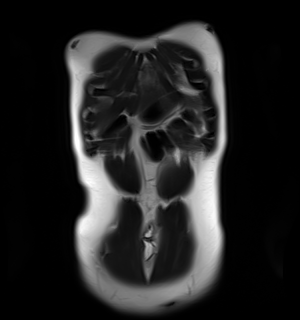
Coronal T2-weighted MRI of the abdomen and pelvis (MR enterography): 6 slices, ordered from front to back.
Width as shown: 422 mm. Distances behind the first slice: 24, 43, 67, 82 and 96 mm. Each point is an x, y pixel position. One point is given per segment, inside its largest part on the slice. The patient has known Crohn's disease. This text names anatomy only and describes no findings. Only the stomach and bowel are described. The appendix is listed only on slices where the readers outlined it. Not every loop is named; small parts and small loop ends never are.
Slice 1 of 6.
Stomach (157, 111), small intestine (149, 251), transverse colon (180, 130).
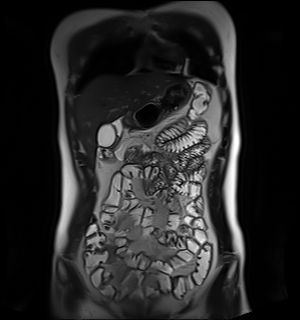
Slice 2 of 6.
Stomach (177, 96), small intestine (187, 219), cecum (96, 243), ascending colon (104, 153), transverse colon (202, 93), sigmoid colon (181, 284).
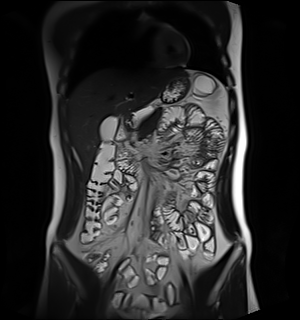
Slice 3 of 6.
Stomach (176, 89), duodenum (122, 134), small intestine (203, 237), cecum (86, 237), ascending colon (103, 167), transverse colon (204, 85), sigmoid colon (209, 247).
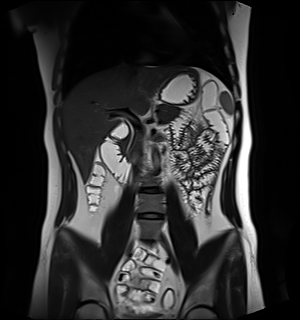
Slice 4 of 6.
Stomach (182, 89), duodenum (110, 152), small intestine (194, 193), ascending colon (93, 189), descending colon (215, 119), sigmoid colon (167, 301).
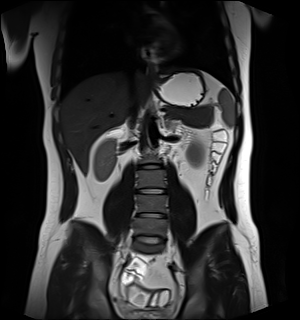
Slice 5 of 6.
Stomach (186, 89), duodenum (119, 133), small intestine (141, 271), descending colon (220, 137), sigmoid colon (137, 295).
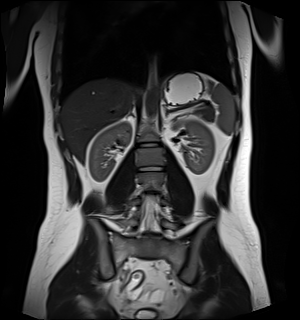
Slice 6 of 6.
Stomach (182, 89), sigmoid colon (133, 287), rectum (147, 313).
Course from stomach to rectum: stomach on slices 1, 2, 3, 4, 5 and 6; duodenum on slices 3, 4 and 5; small intestine on slices 1, 2, 3, 4 and 5; cecum on slices 2 and 3; ascending colon on slices 2, 3 and 4; transverse colon on slices 1, 2 and 3; descending colon on slices 4 and 5; sigmoid colon on slices 2, 3, 4, 5 and 6; rectum on slice 6.